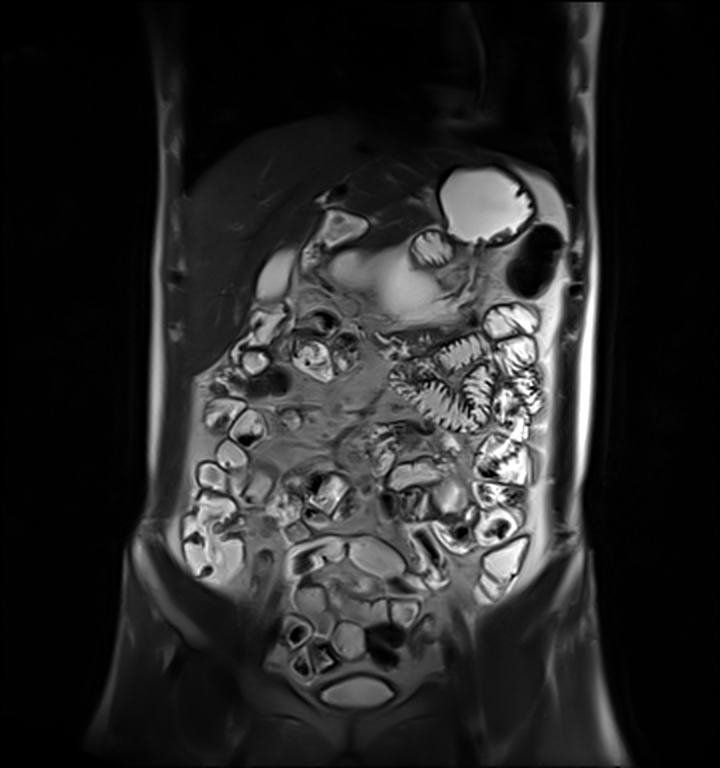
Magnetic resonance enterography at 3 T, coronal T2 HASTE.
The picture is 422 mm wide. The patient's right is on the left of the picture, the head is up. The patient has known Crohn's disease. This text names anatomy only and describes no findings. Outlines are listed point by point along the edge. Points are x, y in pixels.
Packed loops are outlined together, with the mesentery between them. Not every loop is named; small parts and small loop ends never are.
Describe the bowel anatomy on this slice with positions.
The stomach occupies outline (484, 162) (507, 166) (521, 176) (535, 196) (537, 215) (513, 241) (495, 248) (495, 271) (483, 284) (481, 297) (469, 313) (431, 327) (404, 329) (378, 309) (369, 293) (340, 289) (324, 277) (320, 265) (324, 250) (350, 229) (350, 216) (344, 210) (361, 214) (369, 222) (356, 246) (364, 250) (401, 246) (418, 266) (434, 274) (453, 272) (464, 252) (442, 227) (436, 186) (452, 166).
The duodenum occupies outline (326, 208) (341, 208) (349, 216) (349, 229) (323, 250) (317, 271) (311, 277) (302, 277) (298, 271) (298, 252).
Small bowel, 2 separate parts: outline (500, 302) (535, 306) (541, 316) (535, 339) (539, 346) (537, 363) (543, 407) (531, 420) (527, 440) (533, 452) (533, 483) (527, 488) (525, 523) (513, 537) (493, 547) (476, 547) (465, 555) (445, 554) (449, 583) (425, 596) (419, 619) (411, 624) (405, 643) (387, 663) (378, 665) (366, 655) (357, 661) (344, 661) (327, 673) (311, 677) (296, 673) (292, 652) (282, 639) (282, 620) (294, 609) (294, 588) (284, 571) (286, 542) (276, 524) (259, 507) (243, 501) (238, 505) (230, 491) (230, 474) (214, 461) (220, 436) (208, 431) (202, 421) (214, 370) (238, 340) (250, 346) (269, 346) (282, 332) (310, 316) (319, 320) (320, 332) (338, 324) (355, 332) (359, 357) (345, 373) (329, 383) (320, 383) (284, 363) (291, 376) (287, 393) (249, 402) (267, 420) (267, 435) (251, 448) (251, 463) (267, 466) (278, 476) (288, 470) (343, 474) (351, 484) (349, 509) (343, 517) (330, 521) (325, 531) (379, 538) (407, 554) (410, 550) (396, 520) (386, 515) (380, 503) (380, 484) (372, 475) (372, 462) (366, 451) (378, 426) (396, 420) (422, 421) (418, 412) (388, 385) (390, 362) (425, 358) (463, 338) (478, 327) (482, 314) (492, 304), not counting the area inside outline (434, 434) (437, 434) (437, 441) (429, 453) (411, 459) (398, 459) (404, 450) (417, 448) (424, 438), outline (478, 434) (483, 434) (483, 437) (473, 450) (469, 479) (467, 483) (460, 483) (454, 477) (456, 460) (468, 438) and outline (342, 562) (349, 562) (359, 572) (349, 587) (336, 587) (330, 591) (314, 579) (326, 566); outline (422, 230) (441, 230) (457, 246) (457, 257) (449, 267) (422, 267) (412, 259) (408, 244).
The cecum is seen at outline (184, 512) (208, 528) (243, 536) (245, 569) (227, 587) (208, 587) (188, 571) (178, 541) (178, 522).
The ascending colon occupies outline (202, 460) (211, 460) (227, 472) (229, 493) (239, 506) (237, 517) (228, 521) (225, 529) (208, 527) (186, 515) (198, 489) (194, 474).
Transverse colon, 3 separate parts: outline (286, 298) (295, 304) (293, 319) (267, 345) (248, 343) (248, 322) (252, 312); outline (470, 312) (479, 318) (477, 327) (425, 357) (386, 361) (370, 341) (376, 330) (384, 334) (417, 332) (459, 320); outline (540, 222) (553, 224) (561, 232) (563, 249) (549, 289) (537, 299) (524, 299) (508, 289) (506, 264) (528, 230).
Descending colon: outline (526, 534) (531, 536) (529, 551) (509, 589) (491, 605) (476, 605) (482, 603) (472, 601) (476, 597) (472, 588) (478, 583) (480, 556) (494, 546).
Sigmoid colon: outline (426, 612) (435, 616) (439, 635) (433, 643) (425, 646) (421, 657) (414, 657) (408, 651) (408, 636) (414, 629) (412, 624).